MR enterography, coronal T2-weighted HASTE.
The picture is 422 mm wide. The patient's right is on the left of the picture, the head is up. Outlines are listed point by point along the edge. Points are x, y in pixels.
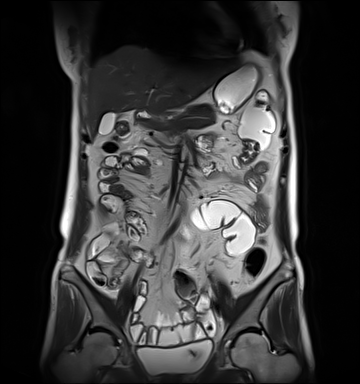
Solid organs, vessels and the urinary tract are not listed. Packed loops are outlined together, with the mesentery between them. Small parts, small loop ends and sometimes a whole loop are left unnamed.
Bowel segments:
- Stomach: outline 177,106 183,107 183,113 165,121 149,121 143,124 136,121 134,118 135,112 139,109 146,109 151,114 160,114 168,108; outline 247,62 252,62 260,68 260,83 251,97 235,112 222,114 214,102 212,96 213,88 221,77
- Small intestine: outline 125,151 136,156 145,156 150,162 150,172 148,175 134,173 122,168 118,171 118,182 132,193 133,197 128,203 128,206 132,210 137,211 146,224 147,231 136,244 154,257 154,264 151,267 147,267 142,263 131,261 120,277 117,290 109,290 98,286 87,276 84,266 85,251 90,241 102,231 104,225 110,222 117,222 122,228 120,233 110,245 111,249 115,249 120,243 125,244 129,239 125,230 122,213 108,213 104,215 99,211 98,199 101,194 97,187 99,180 97,171 104,157 118,155, excluding the area inside outline 116,261 115,264 111,269 111,276 109,277 103,271 102,265 112,264; outline 141,279 144,279 148,284 145,303 139,311 140,320 146,326 154,322 157,312 171,316 178,310 179,300 193,305 201,290 205,289 210,295 210,306 217,321 216,334 211,338 172,347 139,345 134,342 129,333 129,324 133,304 138,294 138,284; outline 206,133 212,133 214,135 214,140 210,152 203,154 197,150 194,141 197,136; outline 210,162 214,162 218,170 207,177 202,172 202,167; outline 259,161 265,161 269,166 268,170 265,173 265,182 258,192 263,196 269,206 269,224 264,232 257,231 257,227 253,223 249,215 251,213 251,205 256,200 257,194 248,188 244,183 244,176 246,172
- Ascending colon: outline 104,142 109,144 115,143 119,146 119,148 115,152 108,153 104,151 101,147
- Transverse colon: outline 120,120 126,120 128,122 131,133 128,141 115,141 113,143 107,142 107,141 113,140 112,136 116,132 116,124; outline 260,89 265,89 272,99 270,106 276,119 276,128 271,135 269,146 260,151 250,164 238,169 231,158 234,155 240,155 245,147 243,141 237,135 239,117 244,107
- Descending colon: outline 252,247 261,247 263,249 259,256 266,257 264,266 248,266 243,264 244,254 246,254
- Sigmoid colon: outline 179,268 184,270 196,284 198,295 193,304 181,299 175,292 173,274; outline 214,199 230,201 248,215 251,222 255,225 255,242 246,253 236,257 228,256 224,249 225,239 221,234 222,227 214,230 200,230 192,223 190,219 191,212 200,204; outline 243,265 248,267 263,267 263,268 254,279 251,280 248,275 244,272